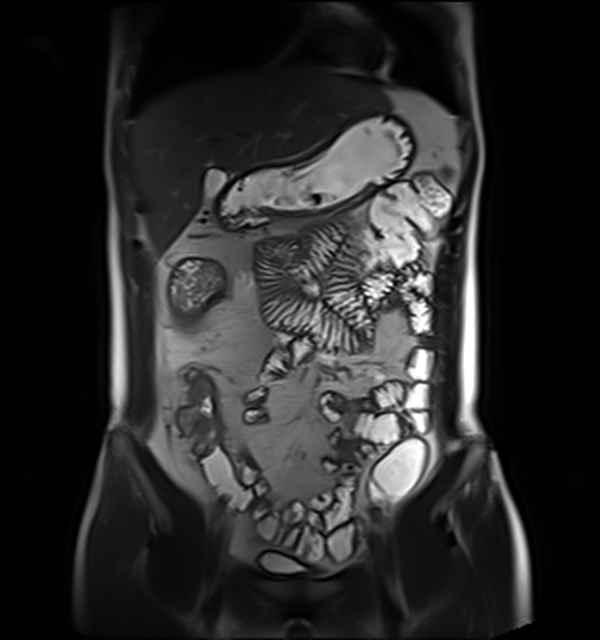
Magnetic resonance enterography at 3 T, coronal T2 HASTE.
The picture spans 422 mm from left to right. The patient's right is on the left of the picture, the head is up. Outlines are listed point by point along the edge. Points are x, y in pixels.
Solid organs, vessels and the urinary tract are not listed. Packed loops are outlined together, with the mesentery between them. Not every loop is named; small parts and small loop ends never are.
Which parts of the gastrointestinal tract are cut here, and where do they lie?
The slice passes through the stomach on both sides of the midline, the jejunum/ileum on both sides of the midline, the ascending colon to the right of the midline, the transverse colon on both sides of the midline and the sigmoid colon to the left of the midline.
The stomach occupies outline 376,112 403,118 415,136 415,157 397,181 374,191 357,205 346,203 321,213 278,213 267,225 243,231 226,231 220,227 212,202 230,178 256,166 273,164 290,154 313,152 327,144 346,124.
The jejunum/ileum lies in 2 separate regions: outline 418,344 435,350 435,365 429,380 429,429 425,433 402,437 365,462 355,492 353,513 323,536 325,555 315,563 298,559 271,543 260,541 252,518 247,513 226,509 206,483 190,451 192,440 178,435 174,414 186,403 188,395 188,386 178,375 178,370 184,364 195,364 203,368 215,384 217,417 225,449 228,452 242,448 249,450 271,486 267,497 276,510 290,500 307,502 336,483 336,476 326,473 320,465 324,456 334,455 328,434 338,425 326,421 318,411 320,394 335,390 348,400 357,400 367,396 372,386 386,378 409,382 404,362 410,350; outline 334,216 343,216 351,231 359,232 363,265 368,270 399,270 420,256 429,264 435,276 433,335 412,335 401,309 382,313 375,322 375,343 369,353 340,353 331,365 324,363 316,353 283,379 267,384 269,395 263,405 269,412 269,421 246,425 242,421 242,398 248,390 260,385 258,372 266,354 276,343 274,332 262,321 258,311 260,300 252,277 252,246 266,236 299,236 306,228 327,222.
Ascending colon: outline 182,256 199,258 205,283 211,294 209,309 185,327 174,321 166,299 168,272 172,264.
The transverse colon appears in 2 parts: outline 198,256 217,260 230,278 238,272 251,274 251,287 242,289 234,283 223,299 212,303 212,294; outline 444,166 453,168 453,179 443,182 453,194 453,207 439,222 437,233 421,242 421,255 399,269 368,269 360,245 360,232 368,225 368,198 402,178 409,178 414,172 429,170 437,174.
Sigmoid colon, 2 separate parts: outline 352,514 363,520 357,549 345,563 332,563 324,553 324,536; outline 412,434 419,434 429,444 429,463 423,477 395,503 370,503 364,486 372,464 392,444.